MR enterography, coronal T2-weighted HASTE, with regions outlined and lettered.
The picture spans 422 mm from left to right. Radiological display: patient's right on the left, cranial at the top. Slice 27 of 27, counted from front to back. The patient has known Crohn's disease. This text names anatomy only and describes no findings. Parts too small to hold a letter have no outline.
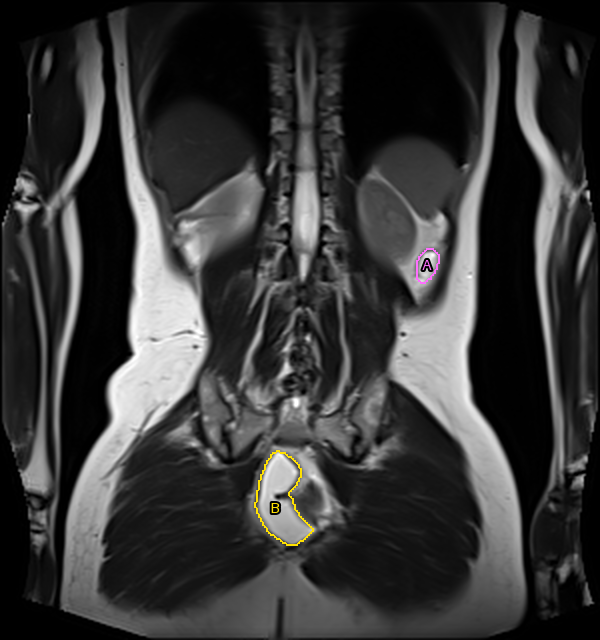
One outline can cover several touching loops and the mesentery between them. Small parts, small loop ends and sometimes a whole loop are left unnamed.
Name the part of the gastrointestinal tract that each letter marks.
A: descending colon
B: rectum